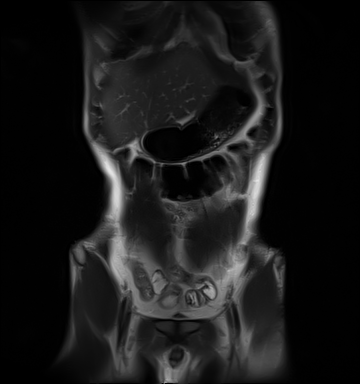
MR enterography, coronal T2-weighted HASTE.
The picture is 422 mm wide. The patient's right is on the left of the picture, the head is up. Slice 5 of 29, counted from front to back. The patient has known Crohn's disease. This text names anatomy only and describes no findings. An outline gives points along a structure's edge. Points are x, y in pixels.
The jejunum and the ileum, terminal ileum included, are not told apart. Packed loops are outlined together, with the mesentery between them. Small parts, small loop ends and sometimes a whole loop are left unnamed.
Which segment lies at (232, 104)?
Stomach.
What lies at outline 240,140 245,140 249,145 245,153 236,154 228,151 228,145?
Transverse colon.
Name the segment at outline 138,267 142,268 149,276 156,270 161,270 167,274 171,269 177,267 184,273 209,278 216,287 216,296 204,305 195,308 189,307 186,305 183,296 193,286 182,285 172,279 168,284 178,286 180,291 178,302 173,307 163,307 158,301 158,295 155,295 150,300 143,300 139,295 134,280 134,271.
Jejunum/ileum.
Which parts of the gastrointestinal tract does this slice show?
The slice passes through the stomach on both sides, the jejunum/ileum on both sides and the transverse colon on both sides.